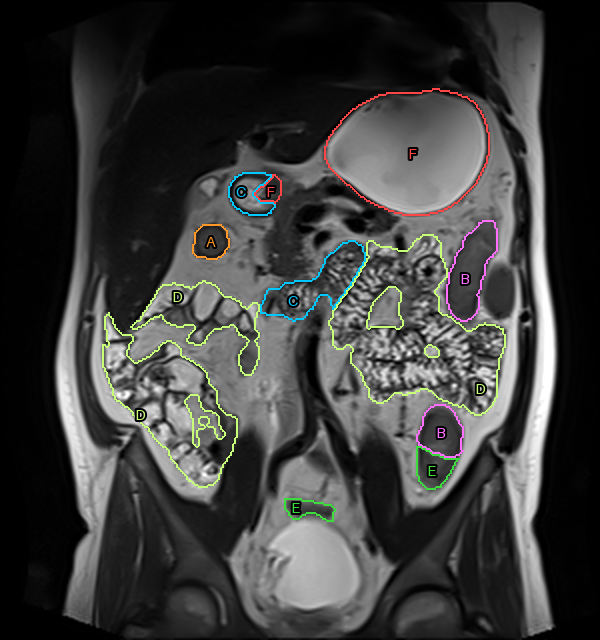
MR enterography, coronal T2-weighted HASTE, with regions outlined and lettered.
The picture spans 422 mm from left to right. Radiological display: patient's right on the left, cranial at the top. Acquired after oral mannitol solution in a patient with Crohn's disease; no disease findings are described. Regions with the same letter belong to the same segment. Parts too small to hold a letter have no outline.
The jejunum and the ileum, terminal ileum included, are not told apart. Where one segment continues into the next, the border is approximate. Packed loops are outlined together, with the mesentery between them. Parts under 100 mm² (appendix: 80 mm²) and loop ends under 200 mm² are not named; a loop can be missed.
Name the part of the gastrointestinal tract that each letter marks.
A: ascending colon
B: descending colon
C: duodenum
D: small bowel
E: sigmoid colon
F: stomach